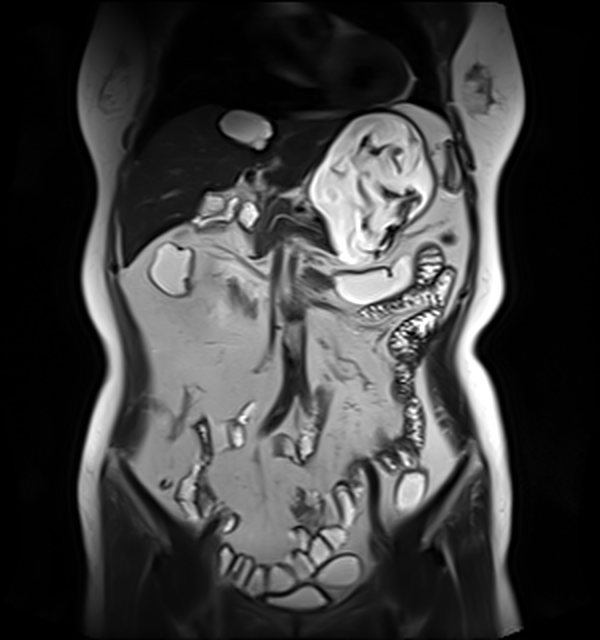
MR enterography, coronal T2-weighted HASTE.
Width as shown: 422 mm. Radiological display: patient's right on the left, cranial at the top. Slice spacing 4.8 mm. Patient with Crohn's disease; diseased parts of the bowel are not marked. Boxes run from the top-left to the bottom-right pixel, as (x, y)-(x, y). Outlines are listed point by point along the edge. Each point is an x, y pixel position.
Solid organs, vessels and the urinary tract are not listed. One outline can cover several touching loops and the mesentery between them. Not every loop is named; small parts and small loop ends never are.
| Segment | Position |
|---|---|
| stomach | box (306, 108)-(439, 265) |
| duodenum | box (236, 200)-(261, 231); box (302, 266)-(335, 291) |
| small bowel | outline (248, 402) (255, 402) (255, 411) (245, 426) (243, 447) (224, 449) (211, 460) (203, 472) (203, 479) (213, 490) (215, 497) (230, 510) (237, 512) (241, 518) (239, 525) (231, 533) (220, 533) (211, 521) (202, 519) (192, 523) (184, 515) (174, 499) (174, 484) (177, 486) (190, 471) (200, 453) (200, 442) (192, 424) (200, 416) (205, 416) (213, 430) (216, 422) (233, 418); outline (424, 242) (437, 244) (443, 250) (445, 263) (453, 266) (457, 275) (443, 315) (425, 344) (413, 376) (415, 393) (425, 412) (425, 445) (419, 461) (417, 465) (391, 475) (382, 471) (379, 477) (369, 480) (357, 502) (357, 517) (347, 530) (347, 541) (317, 570) (315, 577) (300, 581) (285, 593) (268, 591) (250, 595) (227, 575) (218, 573) (218, 548) (229, 544) (236, 552) (251, 556) (258, 564) (279, 562) (292, 549) (286, 535) (288, 530) (298, 525) (290, 511) (296, 488) (327, 494) (336, 482) (348, 479) (348, 468) (354, 460) (372, 457) (376, 451) (378, 430) (383, 430) (388, 438) (395, 438) (402, 431) (402, 406) (390, 395) (394, 358) (388, 353) (386, 342) (390, 332) (410, 314) (396, 313) (379, 323) (362, 323) (356, 312) (362, 306) (395, 298) (412, 287) (414, 254); outline (320, 386) (331, 392) (331, 403) (315, 453) (305, 465) (296, 465) (287, 457) (274, 455) (274, 436) (287, 434) (292, 438) (298, 437) (296, 422) (302, 413) (302, 402) (308, 395) (308, 388) (313, 392) |
| transverse colon | box (148, 242)-(195, 297); outline (232, 194) (239, 196) (239, 205) (237, 215) (229, 225) (210, 225) (207, 229) (198, 229) (190, 223) (192, 216) (209, 218) (221, 212); outline (230, 276) (239, 278) (246, 296) (257, 298) (257, 319) (246, 319) (232, 305) (224, 285) (226, 278); outline (404, 254) (413, 258) (413, 283) (399, 295) (367, 305) (354, 305) (336, 295) (336, 274) (344, 270) (389, 266) |
| descending colon | box (442, 140)-(461, 193) |
| sigmoid colon | box (316, 552)-(363, 587); box (394, 466)-(429, 511) |